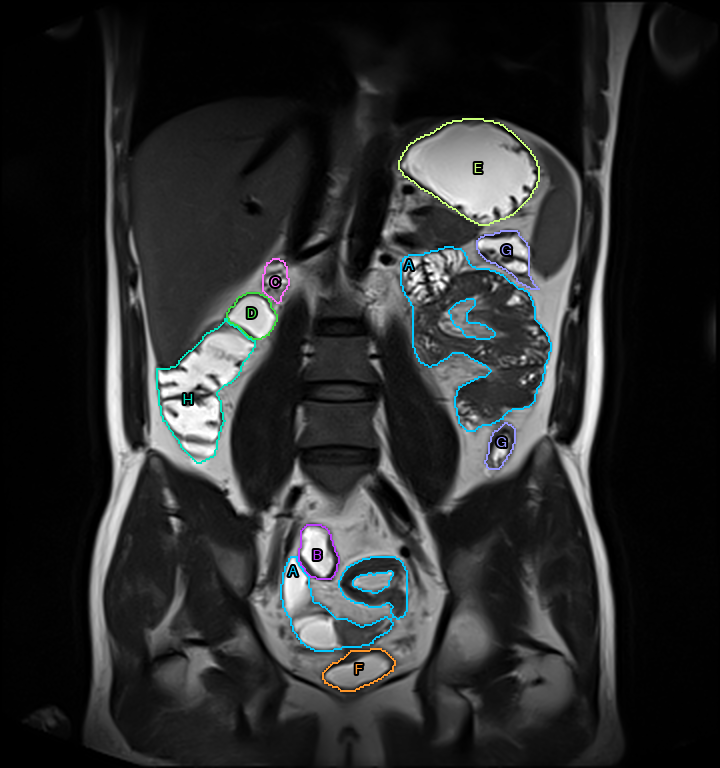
Magnetic resonance enterography at 3 T, coronal T2 HASTE, with regions outlined and lettered.
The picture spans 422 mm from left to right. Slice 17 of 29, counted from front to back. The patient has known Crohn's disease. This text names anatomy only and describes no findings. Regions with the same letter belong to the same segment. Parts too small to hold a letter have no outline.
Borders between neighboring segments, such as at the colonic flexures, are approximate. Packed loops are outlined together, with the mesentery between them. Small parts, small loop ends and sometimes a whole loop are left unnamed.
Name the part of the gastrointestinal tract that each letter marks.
A: jejunum/ileum
B: sigmoid colon
C: duodenum
D: transverse colon
E: stomach
F: rectum
G: descending colon
H: ascending colon